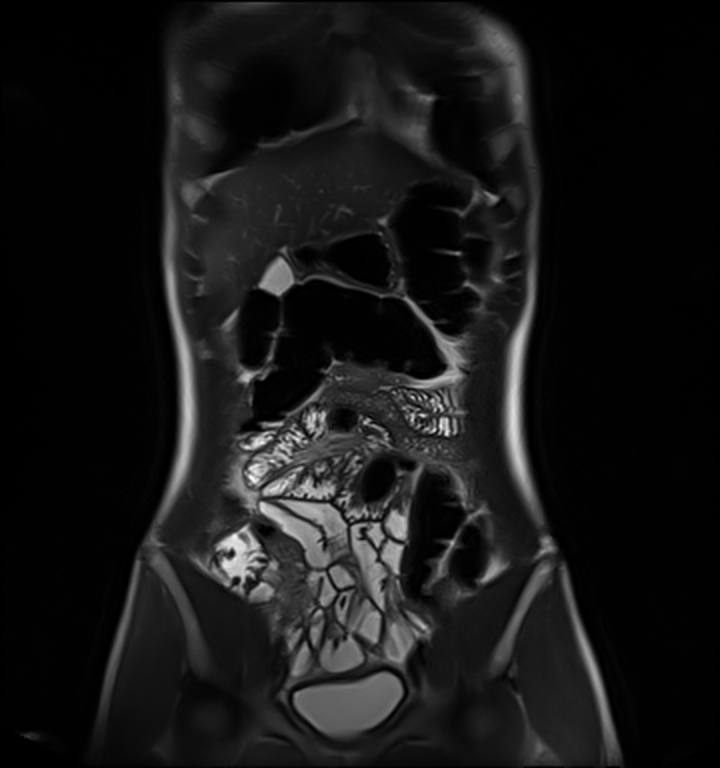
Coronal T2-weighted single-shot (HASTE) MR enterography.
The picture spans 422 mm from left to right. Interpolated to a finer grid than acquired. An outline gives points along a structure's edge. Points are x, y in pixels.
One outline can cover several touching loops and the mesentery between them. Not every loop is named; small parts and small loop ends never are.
This slice shows the stomach, the jejunum/ileum on both sides, the cecum on the right side, the ascending colon on the right side, the transverse colon on both sides, the descending colon on the left side and the sigmoid colon.
{"stomach": "outline 376,226 385,230 399,262 401,277 393,291 346,283 327,273 302,275 292,265 290,254 298,246 325,246 350,232", "jejunum/ileum": "outline 334,364 395,372 409,378 412,388 449,386 453,390 463,418 463,465 475,474 475,511 466,513 468,484 453,463 405,451 399,455 376,455 361,474 359,493 366,502 377,504 390,495 396,478 409,470 407,487 413,492 409,506 411,533 399,585 409,611 431,624 431,631 401,663 370,661 357,673 345,677 317,671 292,677 282,643 282,626 300,613 302,600 283,585 269,603 252,603 242,595 264,569 266,556 252,526 246,523 256,511 258,494 246,487 242,479 244,458 238,449 238,438 244,432 279,426 288,416 315,402, excluding the area inside outline 326,432 357,432 361,436 361,445 318,457 309,463 296,459 298,452", "cecum": "outline 244,524 251,526 261,544 265,565 245,591 236,593 221,573 208,567 204,556 218,532 231,532", "ascending colon": "outline 228,494 237,496 247,512 245,523 231,531 222,529 222,512 218,507 220,498", "transverse colon": "outline 448,176 463,176 473,186 471,203 457,215 461,259 479,294 479,305 469,327 457,337 446,337 431,328 447,360 445,373 433,379 412,379 383,367 332,359 321,372 319,385 303,403 277,421 264,421 255,429 246,427 248,392 268,375 270,364 248,373 238,363 232,324 244,296 254,288 279,296 294,284 325,280 376,296 405,298 406,266 392,229 392,218 410,199 412,188, excluding the area inside outline 412,306 415,306 421,312 421,315 425,316 429,320 429,323 431,324 431,327 416,313 416,310", "descending colon": "outline 462,232 489,238 493,244 491,263 481,281 470,281 468,268 462,259", "sigmoid colon": "outline 380,454 409,458 415,462 417,471 402,471 395,478 389,495 372,503 362,497 360,482 368,464; outline 424,466 449,468 465,510 465,521 485,520 489,565 473,589 448,593 437,602 433,613 416,615 410,611 412,600 404,597 400,576 412,533 410,506 416,478, excluding the area inside outline 452,540 453,545 445,558 445,577 439,582 439,585 431,595 426,595 424,586 434,575 434,570 436,569 434,560 441,560 444,557"}